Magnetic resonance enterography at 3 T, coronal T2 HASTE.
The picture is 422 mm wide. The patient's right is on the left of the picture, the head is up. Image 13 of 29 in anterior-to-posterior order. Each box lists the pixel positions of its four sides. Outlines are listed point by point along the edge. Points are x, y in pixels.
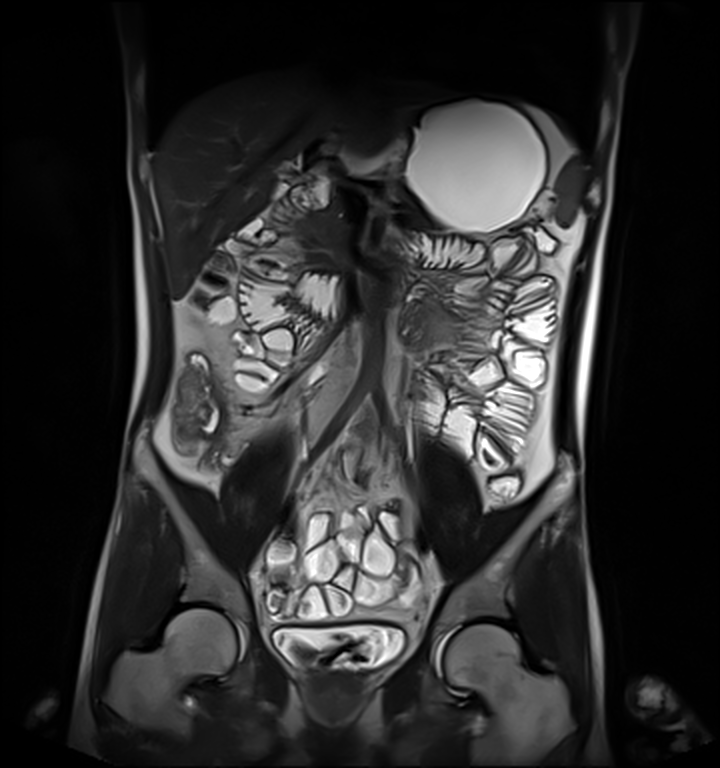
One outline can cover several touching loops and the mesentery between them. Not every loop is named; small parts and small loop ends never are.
The slice passes through the stomach on the left side, the duodenum on both sides, the small bowel on both sides, the cecum on the right side, the ascending colon on the right side, the transverse colon on the left side, the descending colon on the left side and the sigmoid colon.
The stomach is seen at box left=402, top=96, right=549, bottom=235.
The duodenum lies in 3 separate regions: outline (310, 174) (323, 174) (331, 180) (331, 205) (325, 211) (310, 213) (290, 223) (276, 241) (278, 232) (268, 225) (272, 206) (286, 195) (290, 186); box left=292, top=268, right=341, bottom=327; outline (410, 230) (427, 230) (445, 236) (445, 255) (449, 261) (445, 269) (418, 271) (415, 279) (405, 289) (400, 289) (398, 262) (392, 248) (398, 238).
Small bowel, 4 separate parts: outline (190, 352) (201, 352) (209, 360) (215, 389) (221, 392) (227, 410) (223, 439) (229, 455) (220, 453) (215, 456) (213, 463) (219, 468) (215, 471) (198, 467) (198, 458) (201, 456) (201, 461) (205, 462) (210, 453) (212, 440) (200, 431) (202, 424) (210, 419) (210, 408) (190, 381) (194, 367) (194, 362) (189, 357) (186, 359); box left=230, top=256, right=325, bottom=415; box left=264, top=504, right=407, bottom=623; box left=402, top=234, right=557, bottom=473.
The cecum is seen at outline (186, 360) (193, 362) (189, 381) (209, 408) (209, 419) (199, 428) (201, 435) (211, 440) (205, 461) (202, 461) (201, 449) (189, 457) (180, 455) (170, 439) (170, 410) (176, 403) (178, 382) (188, 367).
The ascending colon occupies outline (254, 216) (265, 220) (266, 232) (270, 231) (270, 226) (275, 228) (277, 239) (241, 259) (229, 256) (235, 262) (235, 269) (225, 285) (229, 286) (231, 297) (237, 300) (239, 313) (233, 323) (216, 327) (208, 323) (199, 311) (192, 309) (192, 286) (202, 264) (212, 254) (226, 253) (222, 249) (222, 240).
The transverse colon is seen at outline (526, 222) (541, 224) (559, 240) (559, 247) (553, 255) (540, 253) (531, 237) (514, 233).
The descending colon is seen at box left=486, top=468, right=525, bottom=499.
The sigmoid colon appears in 2 parts: box left=336, top=442, right=371, bottom=491; box left=396, top=554, right=423, bottom=607.